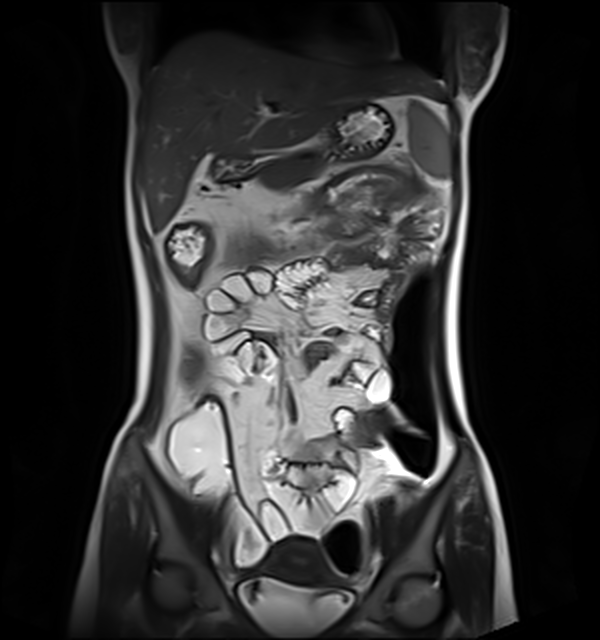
Coronal T2-weighted MRI of the abdomen and pelvis (MR enterography).
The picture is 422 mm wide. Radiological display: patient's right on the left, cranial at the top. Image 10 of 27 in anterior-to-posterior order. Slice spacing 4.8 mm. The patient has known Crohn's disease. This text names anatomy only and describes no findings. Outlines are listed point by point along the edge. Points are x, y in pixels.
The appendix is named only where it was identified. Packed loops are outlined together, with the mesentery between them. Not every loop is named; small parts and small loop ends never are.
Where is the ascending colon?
Outline (186, 346) (199, 348) (205, 360) (203, 371) (193, 385) (186, 385) (180, 379) (178, 371).
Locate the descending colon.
Outline (420, 274) (431, 276) (435, 282) (431, 298) (429, 365) (431, 389) (437, 400) (435, 429) (439, 437) (408, 425) (408, 420) (392, 399) (394, 378) (388, 365) (388, 356) (394, 345) (394, 304).
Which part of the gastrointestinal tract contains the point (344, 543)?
Sigmoid colon.
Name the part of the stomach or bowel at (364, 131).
Stomach.
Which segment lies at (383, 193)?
Transverse colon.
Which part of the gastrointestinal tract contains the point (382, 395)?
Small intestine.
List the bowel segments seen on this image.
Seen on this image: the stomach on both sides of the midline, the small intestine on both sides of the midline, the ascending colon on the patient's right, the transverse colon on both sides of the midline, the descending colon on the patient's left and the sigmoid colon.